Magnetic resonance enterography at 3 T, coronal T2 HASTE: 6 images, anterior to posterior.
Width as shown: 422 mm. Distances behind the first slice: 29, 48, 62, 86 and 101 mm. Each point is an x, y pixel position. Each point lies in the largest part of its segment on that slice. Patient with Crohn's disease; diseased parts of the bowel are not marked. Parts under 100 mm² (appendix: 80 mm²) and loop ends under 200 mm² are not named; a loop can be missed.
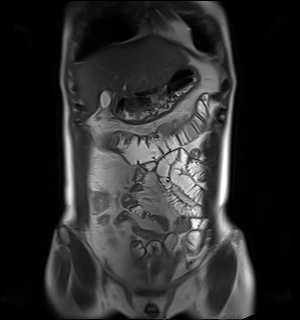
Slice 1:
Stomach (134, 106), small intestine (jejunum and ileum) (195, 223), transverse colon (134, 149), sigmoid colon (193, 241).
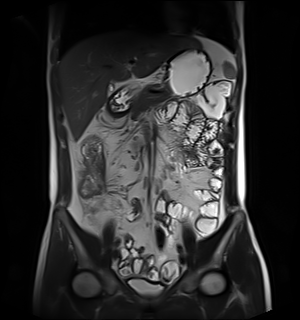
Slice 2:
Stomach (187, 73), duodenum (137, 145), small intestine (jejunum and ileum) (217, 183), cecum (87, 188), ascending colon (92, 149), transverse colon (212, 101), sigmoid colon (205, 226).
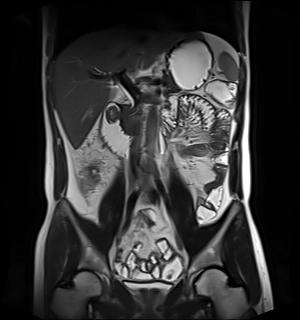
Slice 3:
Stomach (189, 63), duodenum (114, 137), small intestine (jejunum and ileum) (224, 158), cecum (86, 184), ascending colon (92, 170), transverse colon (223, 93), sigmoid colon (173, 268).
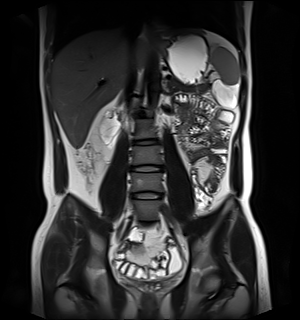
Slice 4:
Stomach (187, 57), duodenum (111, 126), small intestine (jejunum and ileum) (225, 133), descending colon (226, 96), sigmoid colon (175, 265), rectum (147, 300).
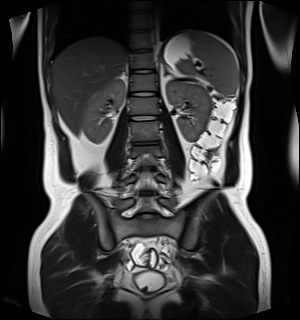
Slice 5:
Stomach (179, 48), small intestine (jejunum and ileum) (165, 263), descending colon (210, 140), sigmoid colon (142, 257), rectum (148, 282).
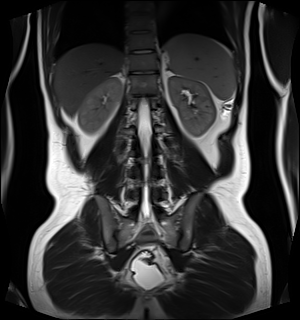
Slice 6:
Descending colon (226, 108), sigmoid colon (147, 254), rectum (146, 274).
Course from stomach to rectum: stomach (slices 1, 2, 3, 4 and 5); duodenum (slices 2, 3 and 4); small intestine (jejunum and ileum) (slices 1, 2, 3, 4 and 5); cecum (slices 2 and 3); ascending colon (slices 2 and 3); transverse colon (slices 1, 2 and 3); descending colon (slices 4, 5 and 6); sigmoid colon (slices 1, 2, 3, 4, 5 and 6); rectum (slices 4, 5 and 6).